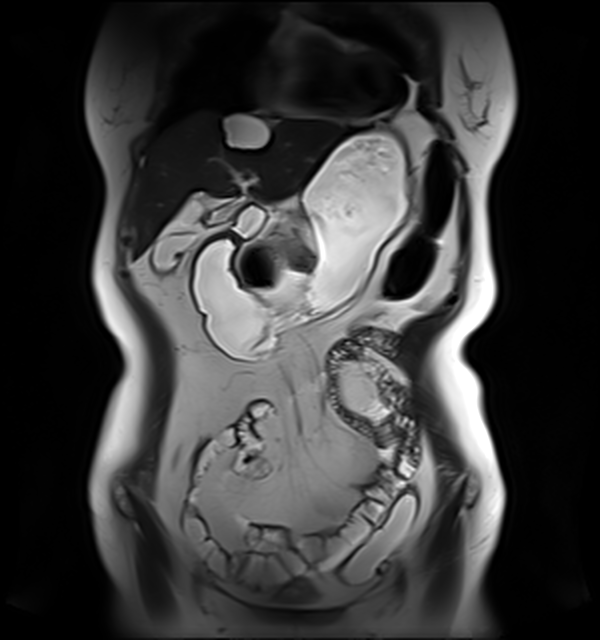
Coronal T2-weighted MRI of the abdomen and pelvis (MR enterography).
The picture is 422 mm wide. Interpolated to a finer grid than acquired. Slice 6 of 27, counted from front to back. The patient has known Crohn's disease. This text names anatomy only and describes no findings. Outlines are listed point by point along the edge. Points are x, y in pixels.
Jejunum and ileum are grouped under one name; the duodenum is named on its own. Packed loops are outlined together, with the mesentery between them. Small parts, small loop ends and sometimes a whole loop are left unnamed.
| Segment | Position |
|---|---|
| stomach | outline 370,128 391,128 405,140 413,187 407,221 381,250 359,303 327,323 298,325 290,329 281,347 259,361 234,361 214,351 198,325 186,291 186,276 196,248 212,234 233,230 243,238 233,256 233,273 239,285 260,296 271,296 283,290 286,284 309,272 318,263 314,236 300,207 300,190 332,146 348,134 |
| duodenum | outline 248,202 259,202 269,210 267,225 253,239 244,239 230,227 238,210 |
| small bowel | outline 352,326 375,326 401,334 401,355 397,363 373,351 369,355 407,388 407,409 419,422 421,430 421,463 417,471 393,500 387,519 369,534 367,541 349,559 315,579 275,591 254,591 212,573 180,527 180,514 190,487 190,458 198,442 217,436 226,426 233,424 250,400 267,398 275,406 273,415 255,422 255,429 263,438 261,457 271,466 269,475 252,479 234,473 230,466 236,448 232,447 218,453 209,462 197,484 199,513 207,522 211,537 226,552 243,554 248,551 236,512 258,524 285,526 295,540 302,534 337,528 362,499 360,486 370,479 380,463 378,448 369,437 350,429 329,407 322,405 324,356 336,340 348,335, minus the area inside outline 346,362 357,362 365,366 367,375 377,388 377,401 365,413 350,409 342,401 340,370 |
| transverse colon | outline 170,232 193,232 197,239 173,273 156,275 150,269 148,256 154,242; outline 238,194 245,194 247,201 233,214 231,219 219,225 204,225 202,223 202,218 208,210 227,204; outline 272,224 291,226 295,237 310,254 317,256 317,263 309,271 286,265 273,287 248,285 240,269 242,248 261,238; outline 434,140 445,140 453,148 457,172 451,209 437,238 435,267 427,283 413,297 384,301 376,297 378,278 388,256 420,219 422,178 |
| sigmoid colon | outline 408,484 417,486 421,505 417,517 405,534 405,541 379,566 379,573 373,579 359,585 344,583 338,577 336,568 349,560 368,541 370,534 388,519 394,500 |